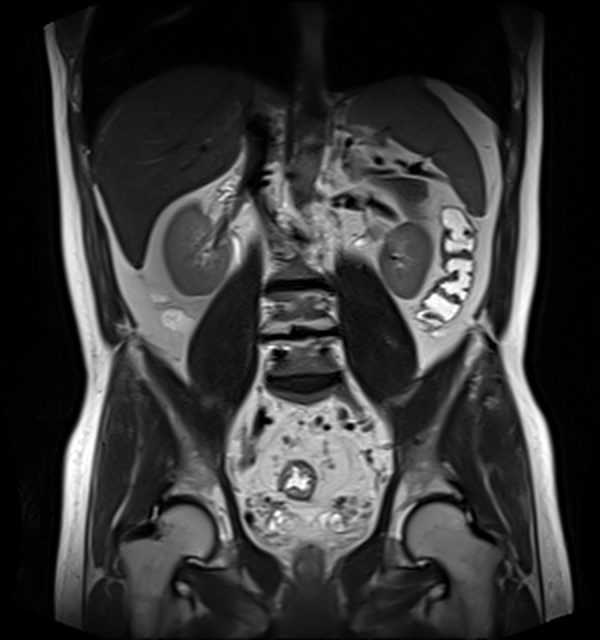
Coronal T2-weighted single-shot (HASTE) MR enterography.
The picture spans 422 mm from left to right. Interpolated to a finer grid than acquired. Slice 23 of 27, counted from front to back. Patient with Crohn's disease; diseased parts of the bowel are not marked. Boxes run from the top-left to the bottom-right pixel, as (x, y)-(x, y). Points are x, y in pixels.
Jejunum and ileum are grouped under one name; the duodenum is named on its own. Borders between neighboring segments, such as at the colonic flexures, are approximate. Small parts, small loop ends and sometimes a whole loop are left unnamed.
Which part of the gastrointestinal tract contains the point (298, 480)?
Sigmoid colon.
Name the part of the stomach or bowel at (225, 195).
Duodenum.
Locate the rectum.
Box (290, 546)-(325, 585).
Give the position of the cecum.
Box (160, 304)-(193, 329).
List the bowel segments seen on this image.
This slice shows the duodenum on the patient's right, the cecum on the patient's right, the descending colon on the patient's left, the sigmoid colon and the rectum.